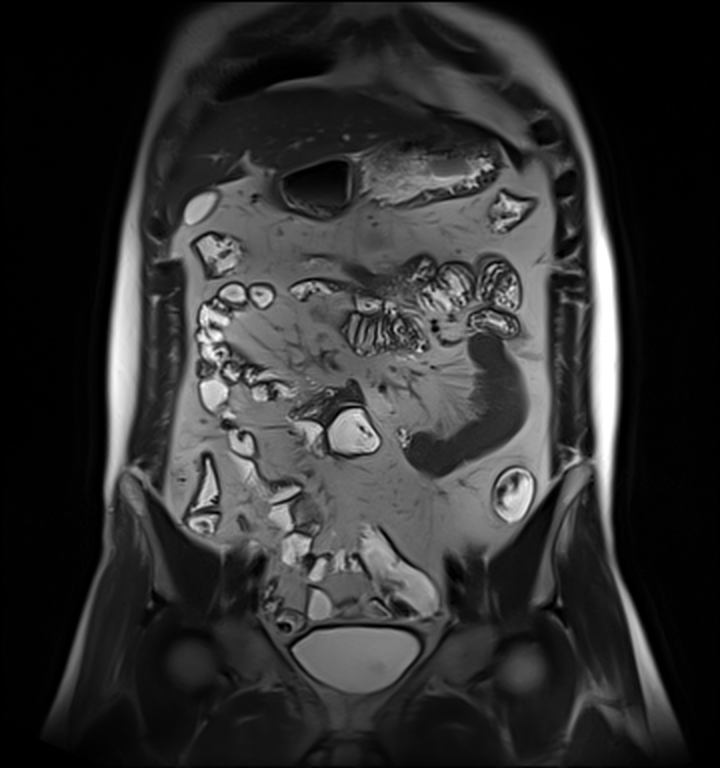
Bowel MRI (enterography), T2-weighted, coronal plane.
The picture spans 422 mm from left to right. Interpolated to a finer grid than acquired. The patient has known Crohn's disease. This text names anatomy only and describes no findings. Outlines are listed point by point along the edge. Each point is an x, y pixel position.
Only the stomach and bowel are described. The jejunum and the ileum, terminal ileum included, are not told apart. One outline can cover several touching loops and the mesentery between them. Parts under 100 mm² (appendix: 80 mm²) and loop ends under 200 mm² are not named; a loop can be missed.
The stomach is seen at outline (464, 126) (487, 130) (501, 158) (495, 181) (475, 195) (419, 207) (380, 207) (358, 199) (341, 215) (327, 221) (282, 211) (270, 197) (272, 178) (288, 168) (332, 156) (355, 158) (390, 138) (437, 138).
The small bowel lies in 3 separate regions: outline (204, 450) (215, 456) (221, 486) (221, 521) (217, 531) (209, 537) (196, 535) (182, 523) (182, 514) (198, 483) (196, 462); outline (230, 280) (244, 284) (269, 282) (277, 292) (275, 301) (267, 309) (248, 305) (243, 311) (238, 311) (225, 328) (225, 339) (250, 362) (297, 386) (298, 400) (305, 400) (326, 386) (341, 388) (350, 380) (355, 380) (363, 392) (363, 403) (342, 405) (325, 422) (323, 453) (314, 453) (290, 429) (288, 414) (297, 399) (256, 403) (248, 388) (243, 383) (236, 383) (229, 390) (229, 407) (235, 412) (237, 425) (255, 436) (255, 461) (261, 477) (268, 482) (284, 478) (301, 482) (305, 493) (321, 512) (323, 527) (313, 540) (313, 551) (316, 554) (334, 550) (355, 552) (363, 571) (330, 573) (319, 585) (334, 600) (365, 600) (377, 596) (379, 603) (389, 612) (385, 619) (336, 619) (312, 623) (295, 633) (286, 633) (262, 611) (262, 588) (270, 578) (277, 580) (277, 593) (288, 608) (303, 610) (306, 578) (299, 569) (280, 561) (278, 544) (282, 534) (268, 523) (266, 502) (240, 481) (220, 420) (210, 415) (198, 401) (198, 380) (194, 371) (198, 359) (194, 341) (196, 310); outline (422, 252) (431, 254) (438, 262) (461, 260) (468, 264) (475, 264) (482, 254) (497, 254) (515, 266) (523, 284) (523, 303) (517, 317) (525, 335) (508, 341) (505, 349) (523, 374) (527, 419) (503, 447) (460, 465) (445, 477) (428, 477) (414, 469) (398, 445) (396, 430) (431, 432) (445, 440) (476, 419) (478, 414) (470, 398) (480, 370) (468, 355) (470, 330) (466, 323) (474, 306) (455, 313) (424, 315) (421, 325) (429, 347) (419, 355) (401, 351) (358, 355) (338, 331) (340, 320) (352, 307) (347, 293) (298, 301) (288, 291) (302, 278) (343, 278) (342, 264) (359, 264) (372, 272) (385, 272).
The transverse colon lies in 2 separate regions: outline (206, 230) (233, 234) (245, 248) (243, 261) (215, 279) (204, 275) (198, 258) (190, 249) (192, 238); outline (500, 188) (522, 196) (535, 196) (537, 207) (511, 231) (492, 233) (486, 227) (486, 210).
The descending colon is seen at outline (508, 466) (527, 468) (537, 482) (533, 503) (517, 523) (502, 521) (492, 509) (494, 480).
The sigmoid colon appears in 2 parts: outline (344, 406) (363, 406) (367, 410) (381, 436) (381, 447) (375, 453) (353, 459) (328, 453) (324, 428); outline (366, 524) (379, 526) (410, 562) (435, 580) (441, 592) (441, 609) (435, 617) (429, 621) (394, 617) (380, 603) (378, 582) (366, 573) (358, 555) (358, 538).